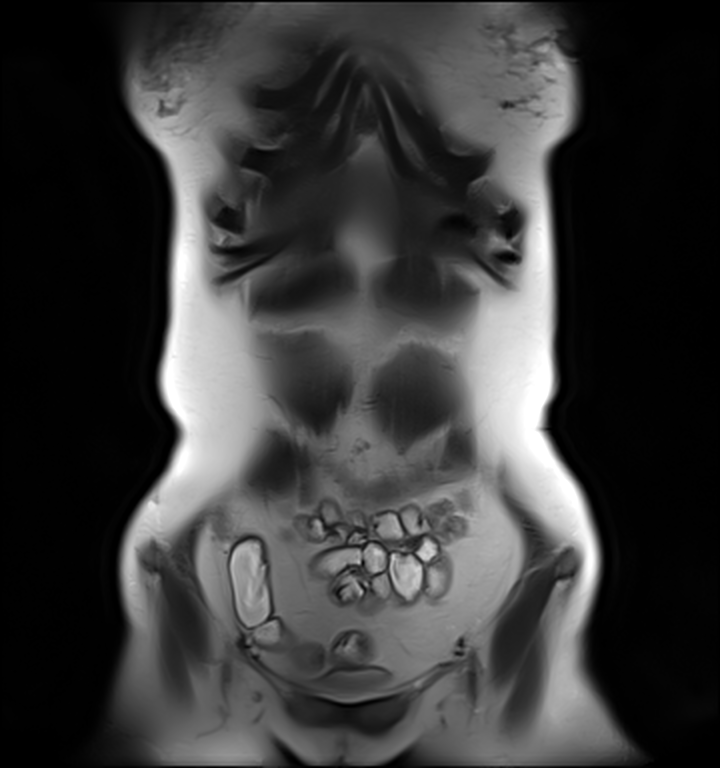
Bowel MRI (enterography), T2-weighted, coronal plane.
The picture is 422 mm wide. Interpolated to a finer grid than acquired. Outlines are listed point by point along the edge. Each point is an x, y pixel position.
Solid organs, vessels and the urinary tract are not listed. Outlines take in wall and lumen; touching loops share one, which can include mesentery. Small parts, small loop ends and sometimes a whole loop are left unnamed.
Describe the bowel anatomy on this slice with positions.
Seen on this image: the jejunum/ileum on both sides of the midline and the transverse colon.
The jejunum/ileum lies in 3 separate regions: outline 244,534 259,534 267,542 273,615 283,620 298,642 317,642 323,648 325,661 319,669 304,667 285,651 260,647 250,635 252,630 236,619 230,597 228,548; outline 322,498 331,498 342,514 359,510 364,516 380,508 399,510 404,504 415,504 425,512 434,502 449,498 453,511 465,522 465,533 453,545 443,548 451,562 451,583 445,595 437,601 422,595 415,603 406,603 390,593 387,607 373,615 362,615 357,603 336,603 330,595 332,582 312,573 310,558 318,550 339,546 346,540 330,535 321,543 312,543 292,525 298,514 311,514, excluding the area inside outline 412,536 417,536 417,537 413,541 408,541 407,539 398,539 398,538 411,538 and outline 388,546 391,546 392,548 403,548 404,550 413,550 413,551 400,551 399,549 394,549 392,551; outline 348,628 361,630 369,636 375,652 371,661 350,667 332,657 330,644.
The transverse colon occupies outline 334,464 360,486 375,486 380,480 391,482 404,472 415,472 418,476 441,474 443,479 433,487 406,491 391,501 374,501 340,485 332,471.